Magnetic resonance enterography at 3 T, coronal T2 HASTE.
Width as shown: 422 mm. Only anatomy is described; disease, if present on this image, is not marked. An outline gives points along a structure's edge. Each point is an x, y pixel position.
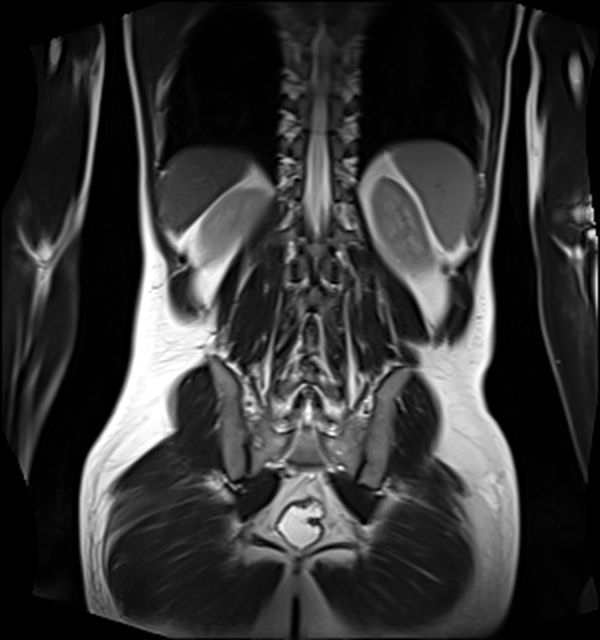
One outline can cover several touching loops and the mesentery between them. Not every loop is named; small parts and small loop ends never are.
The rectum is seen at outline 306,496 323,502 325,533 317,545 300,553 288,547 274,531 274,520 290,500.